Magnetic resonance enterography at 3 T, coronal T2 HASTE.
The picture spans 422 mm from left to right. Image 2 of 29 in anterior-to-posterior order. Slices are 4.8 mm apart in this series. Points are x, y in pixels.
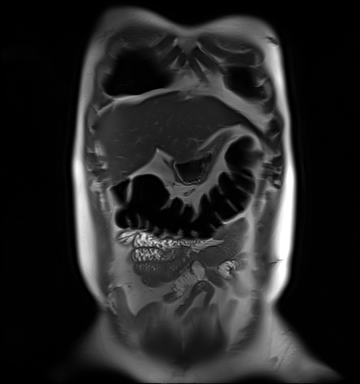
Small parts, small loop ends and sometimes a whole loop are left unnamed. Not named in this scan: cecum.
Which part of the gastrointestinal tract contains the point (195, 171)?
Stomach.
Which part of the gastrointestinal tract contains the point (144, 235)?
Small intestine.
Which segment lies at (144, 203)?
Transverse colon.
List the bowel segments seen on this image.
The slice passes through the stomach, the small intestine on both sides of the midline and the transverse colon on both sides of the midline.